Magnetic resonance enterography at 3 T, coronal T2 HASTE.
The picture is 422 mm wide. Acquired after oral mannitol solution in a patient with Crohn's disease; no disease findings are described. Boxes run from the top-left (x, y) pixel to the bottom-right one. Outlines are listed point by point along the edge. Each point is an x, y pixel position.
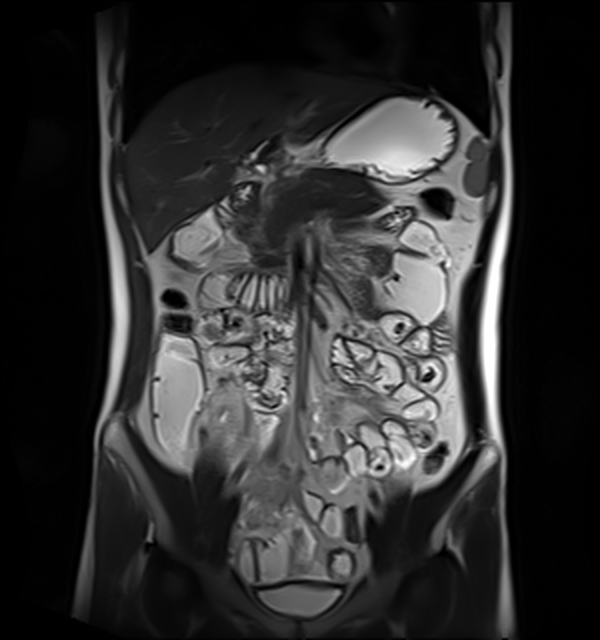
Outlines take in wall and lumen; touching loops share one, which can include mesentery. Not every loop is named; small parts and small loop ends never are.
This slice shows the stomach on both sides of the midline, the duodenum on both sides of the midline, the small bowel on both sides of the midline, the appendix to the right of the midline, the cecum to the right of the midline, the ascending colon to the right of the midline, the transverse colon on both sides of the midline and the sigmoid colon to the left of the midline.
The stomach appears in 2 parts: box (228, 180) to (261, 215); box (320, 94) to (461, 185).
Duodenum, 3 separate parts: outline 230,186 227,209 230,212 243,213 238,213 233,225 224,229 218,225 218,220 214,215 214,206; outline 250,268 291,276 289,293 293,301 285,311 252,317 224,297 226,284 236,274; outline 396,206 415,206 417,213 397,231 374,231 374,216 385,214.
Small bowel, 3 separate parts: outline 212,268 239,270 221,291 228,302 238,310 245,310 248,316 263,318 268,314 281,314 288,306 295,312 297,331 291,340 295,357 285,376 289,395 281,410 281,427 261,461 256,459 254,418 244,403 246,394 232,372 212,367 198,345 196,326 204,312 196,307 196,284 198,278; outline 302,488 321,494 328,504 335,504 343,518 343,531 339,537 330,537 317,527 313,530 313,541 321,552 319,559 323,562 330,548 345,548 355,556 355,573 343,581 304,579 299,573 290,573 277,583 238,579 234,552 240,540 247,542 250,532 260,540 269,540 298,522 304,523 306,510 300,503 304,501; outline 378,244 387,248 391,259 385,275 369,274 373,309 401,314 420,326 439,322 447,312 453,337 447,351 437,354 445,362 445,375 439,393 433,398 437,408 435,435 427,449 417,456 409,469 390,469 377,479 356,477 336,495 316,477 306,446 315,440 319,457 331,458 340,453 334,426 343,428 355,442 360,422 371,422 374,426 382,422 406,423 400,404 391,393 382,393 359,383 346,385 332,373 328,361 328,344 334,334 365,342 394,356 408,355 376,331 373,317 358,317 338,285 338,278 342,275 340,250.
Appendix: box (198, 424) to (209, 447).
The cecum is seen at box (148, 410) to (193, 461).
Ascending colon: box (150, 286) to (209, 421).
Transverse colon, 3 separate parts: outline 212,202 215,202 213,215 217,225 225,230 223,247 209,260 207,267 192,273 174,265 166,257 170,236; outline 410,218 421,218 433,226 443,242 443,249 451,256 445,313 431,325 420,325 401,313 374,309 376,288 370,278 374,274 381,278 390,271 392,254 400,245 396,236; box (418, 186) to (455, 219).
The sigmoid colon appears in 2 parts: box (342, 504) to (359, 545); box (422, 438) to (451, 475).